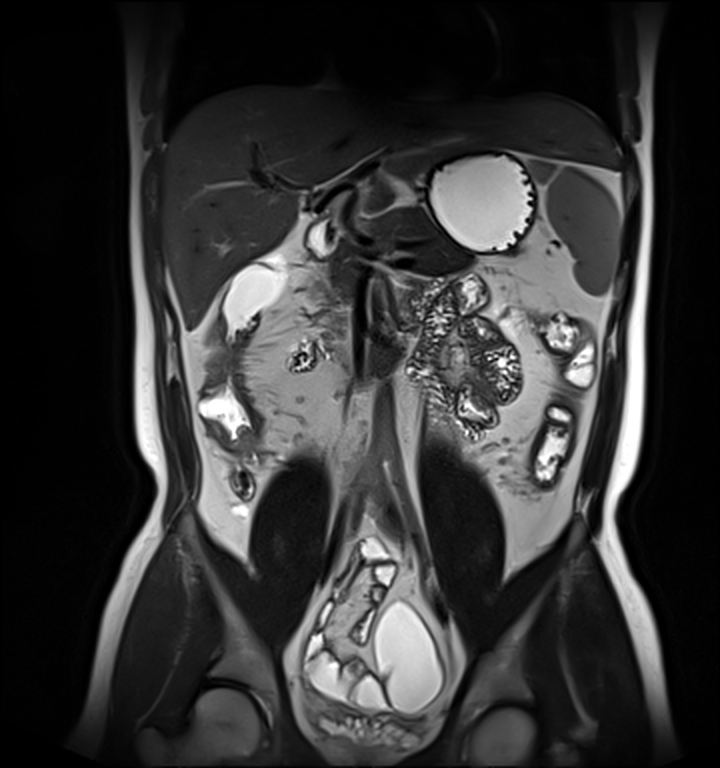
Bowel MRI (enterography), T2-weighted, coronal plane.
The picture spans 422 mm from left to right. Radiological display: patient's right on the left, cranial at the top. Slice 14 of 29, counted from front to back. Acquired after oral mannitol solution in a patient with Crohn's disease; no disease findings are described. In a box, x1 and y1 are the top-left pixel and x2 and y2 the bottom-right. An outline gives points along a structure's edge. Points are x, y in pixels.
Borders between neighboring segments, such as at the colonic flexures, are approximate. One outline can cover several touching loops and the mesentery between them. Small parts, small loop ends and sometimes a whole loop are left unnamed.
The stomach occupies box x1=424 y1=150 x2=537 y2=255.
The duodenum lies in 2 separate regions: box x1=302 y1=214 x2=341 y2=261; outline 430,278 443,278 445,287 433,300 419,331 412,331 402,319 400,292 406,288 411,290 414,286 410,282 414,280.
The jejunum/ileum appears in 4 parts: outline 256,410 265,418 261,449 271,454 265,465 254,465 252,456 244,455 238,449 238,430 250,429; box x1=286 y1=322 x2=335 y2=373; outline 366,536 377,536 387,546 399,566 397,577 377,608 373,629 365,645 352,643 348,632 370,607 366,592 372,578 367,567 360,567 355,574 351,589 345,592 347,601 335,606 323,633 327,645 340,660 359,656 373,672 389,708 379,713 364,713 322,697 308,685 300,669 302,646 314,625 316,614 328,599 334,578 346,567 354,546; outline 470,270 487,282 491,303 485,313 515,344 523,370 521,393 511,403 497,408 499,423 477,443 464,439 453,423 430,423 422,392 406,375 406,364 418,343 420,328 434,300 446,287 446,280, minus the area inside outline 444,370 463,370 457,385 448,383 442,373.
The appendix occupies box x1=228 y1=466 x2=255 y2=501.
The cecum lies at outline 210,420 249,424 249,429 240,427 237,430 237,449 244,456 251,456 243,467 206,435 204,422.
The ascending colon is seen at outline 268,254 281,254 285,258 287,285 279,299 261,314 259,325 241,356 241,373 247,393 253,400 255,415 249,423 225,419 202,421 196,411 196,400 206,375 204,364 208,352 204,334 218,317 220,302 232,276 246,264.
The descending colon occupies outline 528,310 565,312 581,318 593,328 597,342 597,371 581,400 575,447 553,491 536,491 530,485 526,465 532,438 542,427 542,412 554,385 554,366 534,337 532,324 526,321.
The sigmoid colon is seen at box x1=372 y1=600 x2=445 y2=713.